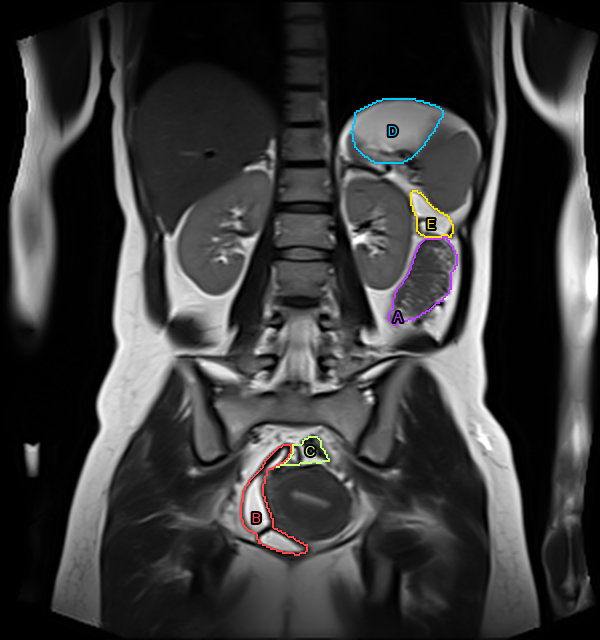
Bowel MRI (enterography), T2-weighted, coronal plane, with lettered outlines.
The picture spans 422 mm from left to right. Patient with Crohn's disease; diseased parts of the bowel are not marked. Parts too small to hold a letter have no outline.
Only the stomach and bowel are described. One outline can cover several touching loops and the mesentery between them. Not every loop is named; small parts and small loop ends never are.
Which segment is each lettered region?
A: small bowel
B: rectum
C: sigmoid colon
D: stomach
E: descending colon